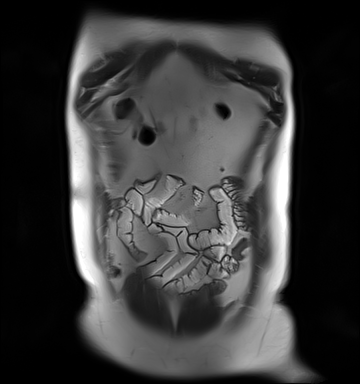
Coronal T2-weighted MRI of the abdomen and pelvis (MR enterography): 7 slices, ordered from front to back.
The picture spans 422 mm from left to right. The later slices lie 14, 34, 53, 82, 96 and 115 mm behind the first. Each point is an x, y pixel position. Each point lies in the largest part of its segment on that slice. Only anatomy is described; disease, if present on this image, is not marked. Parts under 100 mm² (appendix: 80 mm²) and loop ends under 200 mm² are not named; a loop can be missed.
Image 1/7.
Small intestine (jejunum and ileum) (227, 242), transverse colon (126, 108).
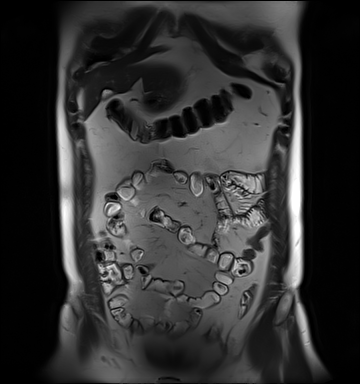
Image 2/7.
Stomach (155, 102), small intestine (jejunum and ileum) (117, 206), cecum (111, 279), ascending colon (104, 251), transverse colon (205, 113), descending colon (247, 298), sigmoid colon (215, 331).
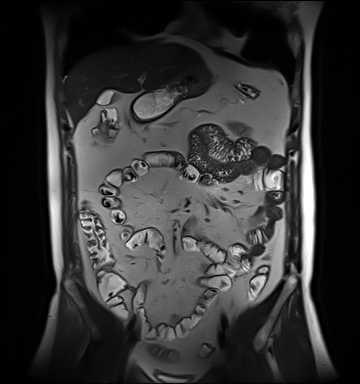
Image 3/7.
Stomach (149, 106), small intestine (jejunum and ileum) (271, 180), cecum (109, 283), ascending colon (99, 250), transverse colon (109, 118), descending colon (257, 283), sigmoid colon (168, 355).
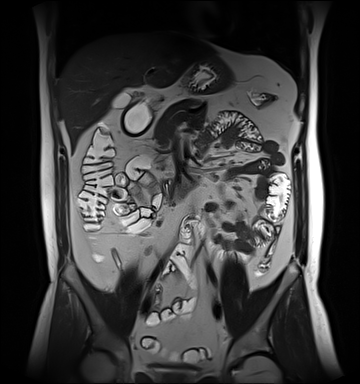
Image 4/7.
Stomach (209, 77), duodenum (202, 143), small intestine (jejunum and ileum) (277, 208), ascending colon (97, 169), transverse colon (256, 98), descending colon (263, 267), sigmoid colon (194, 355).
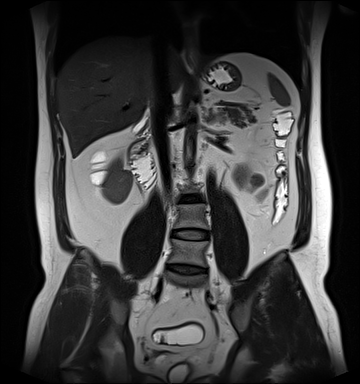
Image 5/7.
Stomach (224, 76), duodenum (140, 160), ascending colon (98, 175), descending colon (281, 196), sigmoid colon (192, 333), rectum (179, 373).
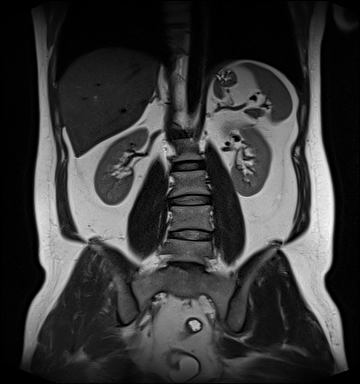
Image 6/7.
Stomach (226, 77), rectum (184, 366).
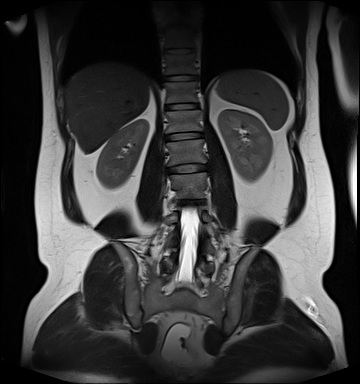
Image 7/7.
Rectum (173, 350).
Course from stomach to rectum: stomach (images 2, 3, 4, 5 and 6); duodenum (images 4 and 5); small intestine (jejunum and ileum) (images 1, 2, 3 and 4); cecum (images 2 and 3); ascending colon (images 2, 3, 4 and 5); transverse colon (images 1, 2, 3 and 4); descending colon (images 2, 3, 4 and 5); sigmoid colon (images 2, 3, 4 and 5); rectum (images 5, 6 and 7).